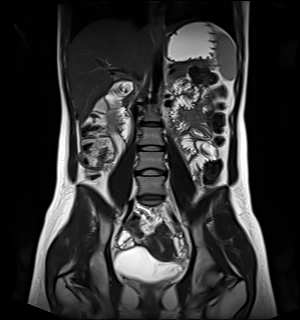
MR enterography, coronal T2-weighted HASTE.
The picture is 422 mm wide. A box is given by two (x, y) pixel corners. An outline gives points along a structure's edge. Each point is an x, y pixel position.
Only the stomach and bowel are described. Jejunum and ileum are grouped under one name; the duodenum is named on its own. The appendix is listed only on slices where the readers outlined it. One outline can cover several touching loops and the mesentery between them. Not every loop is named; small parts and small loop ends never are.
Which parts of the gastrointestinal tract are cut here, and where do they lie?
The stomach lies at box (165, 21)-(217, 62).
Duodenum: outline (121, 79) (127, 79) (133, 83) (133, 90) (123, 100) (123, 103) (127, 107) (131, 117) (131, 128) (126, 142) (119, 135) (118, 120) (112, 112) (107, 109) (107, 105) (104, 99) (112, 84).
Small intestine, 4 separate parts: box (116, 226)-(137, 248); outline (137, 204) (152, 211) (158, 216) (162, 216) (162, 220) (154, 226) (153, 233) (145, 234) (141, 229) (141, 227) (139, 225) (140, 216) (133, 210) (136, 208); outline (186, 74) (188, 74) (193, 82) (207, 86) (208, 90) (204, 96) (212, 100) (213, 114) (210, 123) (210, 130) (213, 134) (212, 143) (216, 148) (217, 156) (215, 159) (205, 163) (203, 175) (201, 178) (201, 184) (204, 186) (202, 188) (199, 188) (191, 177) (192, 172) (177, 140) (177, 135) (169, 113) (172, 100) (170, 98) (170, 93) (167, 92) (166, 90) (176, 79) (181, 78); box (173, 230)-(188, 260).
The cecum occupies box (79, 153)-(116, 179).
The ascending colon lies at box (79, 112)-(117, 154).
Transverse colon, 3 separate parts: box (213, 112)-(225, 133); box (214, 136)-(224, 147); box (216, 102)-(225, 110).
The descending colon lies in 3 separate regions: box (188, 65)-(218, 85); box (206, 84)-(227, 99); outline (212, 160) (217, 160) (223, 164) (223, 168) (220, 169) (217, 167) (211, 167) (206, 164) (207, 162).
The sigmoid colon lies in 3 separate regions: outline (133, 213) (135, 213) (139, 218) (138, 225) (142, 231) (141, 237) (135, 234) (134, 229) (131, 226) (126, 225) (127, 221) (131, 217); box (155, 223)-(171, 235); outline (206, 165) (211, 168) (217, 168) (221, 170) (215, 181) (209, 185) (203, 182) (202, 180) (204, 175) (204, 168).